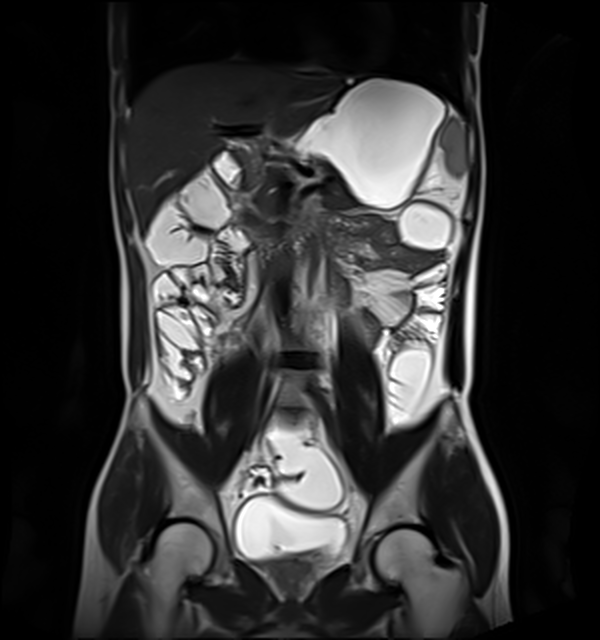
MR enterography, coronal T2-weighted HASTE.
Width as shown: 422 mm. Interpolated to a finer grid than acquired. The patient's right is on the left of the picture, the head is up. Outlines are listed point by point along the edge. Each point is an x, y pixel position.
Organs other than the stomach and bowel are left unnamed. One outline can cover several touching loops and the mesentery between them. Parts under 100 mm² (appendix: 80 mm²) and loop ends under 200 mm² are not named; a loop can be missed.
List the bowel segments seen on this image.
Seen on this image: the stomach on both sides of the midline, the duodenum on both sides of the midline, the small intestine on both sides of the midline, the cecum on the patient's right, the ascending colon on the patient's right, the transverse colon on the patient's right, the descending colon on the patient's left and the sigmoid colon.
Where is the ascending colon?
Outline 166,304 183,304 189,310 203,345 199,351 182,351 185,363 160,369 154,337 154,308; outline 204,168 227,192 233,208 231,219 209,237 190,229 188,218 180,207 182,186.
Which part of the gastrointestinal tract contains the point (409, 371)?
Descending colon.
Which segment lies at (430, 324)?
Small intestine.
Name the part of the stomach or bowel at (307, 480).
Sigmoid colon.
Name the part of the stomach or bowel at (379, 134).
Stomach.